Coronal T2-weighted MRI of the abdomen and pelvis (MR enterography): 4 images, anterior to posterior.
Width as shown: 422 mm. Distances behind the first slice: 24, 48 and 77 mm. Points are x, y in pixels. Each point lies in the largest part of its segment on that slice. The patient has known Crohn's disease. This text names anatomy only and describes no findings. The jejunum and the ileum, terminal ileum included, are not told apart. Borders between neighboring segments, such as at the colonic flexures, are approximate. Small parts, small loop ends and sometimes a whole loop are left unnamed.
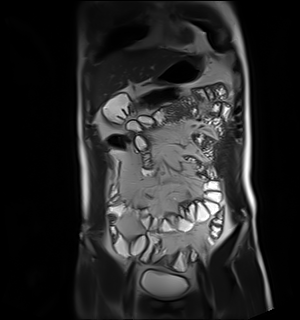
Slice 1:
Stomach (188, 69), small bowel (211, 185), ascending colon (113, 115), transverse colon (153, 99), sigmoid colon (178, 262).
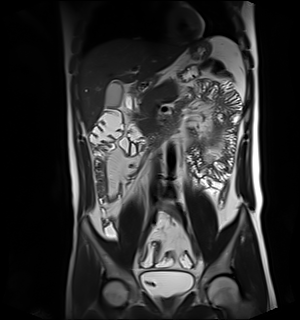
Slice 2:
Stomach (203, 48), duodenum (177, 116), small bowel (219, 186), appendix (105, 222), ascending colon (111, 125), transverse colon (190, 72), sigmoid colon (150, 259).
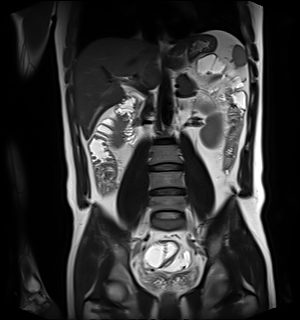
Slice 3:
Stomach (205, 43), duodenum (127, 109), small bowel (110, 175), cecum (105, 188), ascending colon (103, 161), transverse colon (210, 64), descending colon (238, 99), sigmoid colon (161, 254).
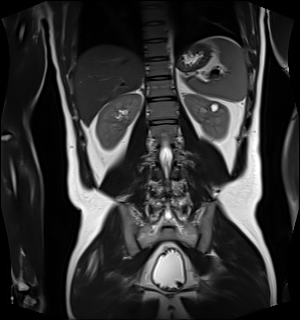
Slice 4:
Stomach (196, 57), sigmoid colon (172, 249), rectum (170, 271).
Summary: stomach (slices 1, 2, 3 and 4); duodenum (slices 2 and 3); small bowel (slices 1, 2 and 3); appendix (slice 2); cecum (slice 3); ascending colon (slices 1, 2 and 3); transverse colon (slices 1, 2 and 3); descending colon (slice 3); sigmoid colon (slices 1, 2, 3 and 4); rectum (slice 4).